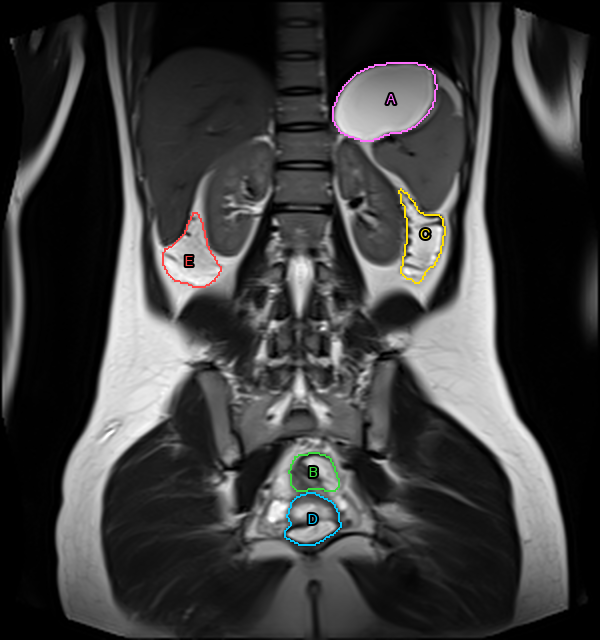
Coronal T2-weighted MRI of the abdomen and pelvis (MR enterography), with lettered outlines.
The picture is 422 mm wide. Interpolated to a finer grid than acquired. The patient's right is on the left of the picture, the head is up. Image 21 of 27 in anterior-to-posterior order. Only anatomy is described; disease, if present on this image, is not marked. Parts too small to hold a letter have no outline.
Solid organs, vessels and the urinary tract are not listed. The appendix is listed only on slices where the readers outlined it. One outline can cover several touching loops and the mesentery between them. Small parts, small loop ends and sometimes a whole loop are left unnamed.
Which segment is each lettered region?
A: stomach
B: sigmoid colon
C: descending colon
D: rectum
E: ascending colon